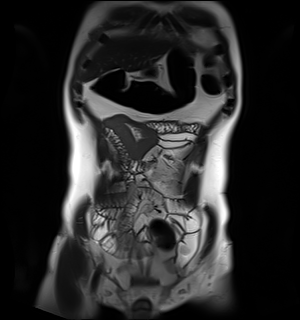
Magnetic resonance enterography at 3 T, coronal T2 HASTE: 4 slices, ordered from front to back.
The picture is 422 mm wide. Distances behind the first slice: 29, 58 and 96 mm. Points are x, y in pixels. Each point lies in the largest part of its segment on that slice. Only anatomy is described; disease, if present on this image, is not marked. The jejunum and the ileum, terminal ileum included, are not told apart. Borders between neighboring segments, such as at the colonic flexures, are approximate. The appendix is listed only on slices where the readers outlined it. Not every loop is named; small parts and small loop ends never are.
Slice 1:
Stomach (152, 72), jejunum/ileum (194, 224), transverse colon (147, 97), descending colon (210, 84), sigmoid colon (186, 250).
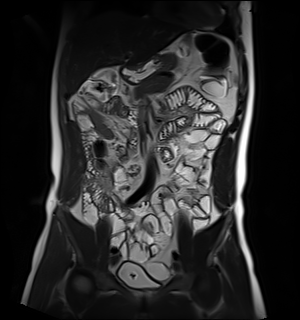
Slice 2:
Stomach (133, 74), jejunum/ileum (189, 138), cecum (105, 182), ascending colon (99, 148), transverse colon (102, 85), descending colon (213, 81), sigmoid colon (159, 271).
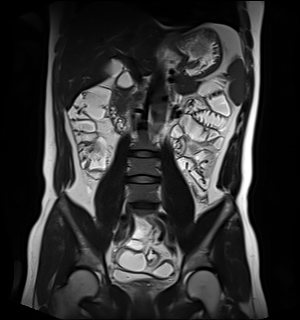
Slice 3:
Stomach (202, 51), duodenum (125, 80), jejunum/ileum (182, 166), cecum (88, 189), ascending colon (90, 105), descending colon (212, 92), sigmoid colon (129, 257).
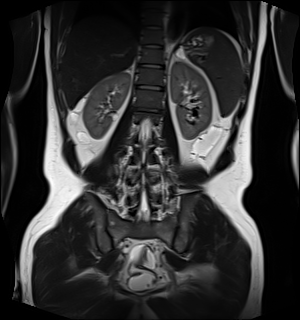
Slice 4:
Stomach (194, 45), ascending colon (75, 115), descending colon (201, 148), sigmoid colon (135, 254), rectum (142, 278).
Summary: stomach (slices 1, 2, 3 and 4); duodenum (slice 3); jejunum/ileum (slices 1, 2 and 3); cecum (slices 2 and 3); ascending colon (slices 2, 3 and 4); transverse colon (slices 1 and 2); descending colon (slices 1, 2, 3 and 4); sigmoid colon (slices 1, 2, 3 and 4); rectum (slice 4).